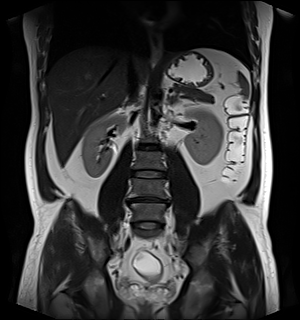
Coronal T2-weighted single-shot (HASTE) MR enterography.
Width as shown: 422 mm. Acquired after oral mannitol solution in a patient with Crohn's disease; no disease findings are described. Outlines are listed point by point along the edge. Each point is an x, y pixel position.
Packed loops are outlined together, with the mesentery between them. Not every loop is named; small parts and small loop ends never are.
Seen on this image: the stomach on the patient's left, the descending colon on the patient's left and the rectum.
{"stomach": "outline (191, 51) (195, 51) (204, 56) (213, 69) (213, 77) (209, 82) (202, 86) (186, 85) (171, 79) (166, 74) (166, 69) (170, 63) (181, 55)", "descending colon": "outline (237, 93) (242, 94) (249, 100) (249, 121) (246, 132) (245, 159) (237, 180) (234, 183) (226, 184) (221, 180) (221, 172) (227, 164) (224, 154) (228, 144) (227, 134) (230, 129) (227, 125) (228, 115) (224, 110) (223, 102) (227, 97)", "rectum": "outline (138, 249) (147, 249) (161, 260) (163, 266) (162, 275) (156, 281) (149, 281) (143, 278) (133, 269) (131, 261) (133, 255)"}